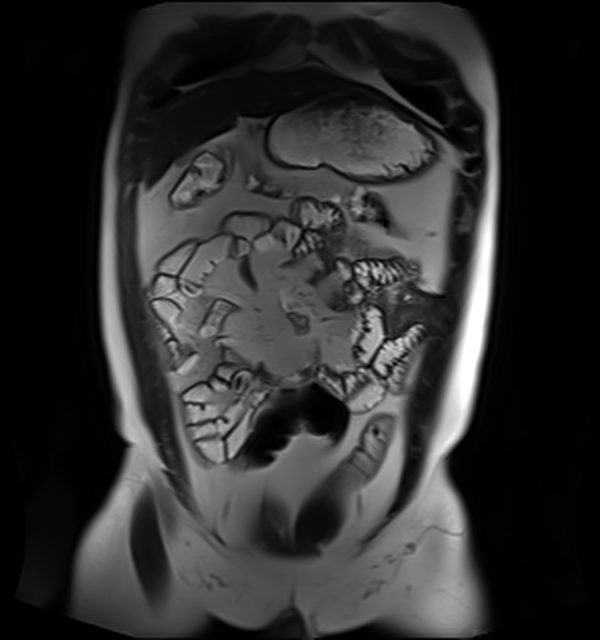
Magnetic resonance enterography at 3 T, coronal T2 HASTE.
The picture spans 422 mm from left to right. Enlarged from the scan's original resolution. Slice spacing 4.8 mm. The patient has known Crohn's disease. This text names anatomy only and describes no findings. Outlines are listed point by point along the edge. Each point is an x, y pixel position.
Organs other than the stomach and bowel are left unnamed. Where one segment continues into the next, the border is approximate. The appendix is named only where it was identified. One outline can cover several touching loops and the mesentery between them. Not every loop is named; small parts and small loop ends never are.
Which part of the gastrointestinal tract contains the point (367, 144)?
Stomach.
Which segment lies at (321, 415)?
Sigmoid colon.
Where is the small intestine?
Outline 300,196 311,196 337,206 343,214 343,223 359,230 372,248 393,246 404,258 419,262 423,278 419,287 431,294 425,333 411,352 401,391 388,393 373,409 365,413 350,413 341,401 317,387 298,385 283,395 272,393 257,410 255,429 237,461 216,463 213,467 198,465 190,459 186,449 178,394 210,377 222,361 220,350 211,339 198,337 198,326 206,312 197,299 188,299 183,304 179,321 173,326 173,333 182,344 189,344 199,354 199,361 185,375 168,371 168,352 156,329 156,318 148,305 146,288 156,273 156,262 184,240 205,240 215,236 220,231 222,220 232,212 263,212 272,218 287,216 292,200, excluding the area inside outline 276,244 289,250 289,259 283,262 284,266 291,266 312,252 317,254 319,265 307,280 312,286 326,278 339,284 339,291 333,292 327,305 334,312 355,312 349,330 351,357 355,360 353,369 340,371 322,363 322,346 316,339 313,342 315,359 298,369 287,380 287,385 280,387 280,380 261,363 255,369 246,365 234,349 234,338 222,333 226,320 240,306 219,295 206,295 206,280 222,262 237,260 241,281 250,290 257,290 250,254 254,250 265,252, outline 338,252 343,252 344,254 347,254 348,256 355,256 356,258 359,258 359,259 354,259 353,261 350,261 347,257 342,257 341,255 338,255 337,257 334,257 and outline 210,392 218,394 231,392 235,397 231,403 214,403 208,397; outline 280,292 283,294 283,303 290,312 299,312 309,318 309,331 305,335 298,335 294,331 286,314 280,309.
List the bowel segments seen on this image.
Seen on this image: the stomach, the small intestine on both sides of the midline, the transverse colon on both sides of the midline and the sigmoid colon on both sides of the midline.